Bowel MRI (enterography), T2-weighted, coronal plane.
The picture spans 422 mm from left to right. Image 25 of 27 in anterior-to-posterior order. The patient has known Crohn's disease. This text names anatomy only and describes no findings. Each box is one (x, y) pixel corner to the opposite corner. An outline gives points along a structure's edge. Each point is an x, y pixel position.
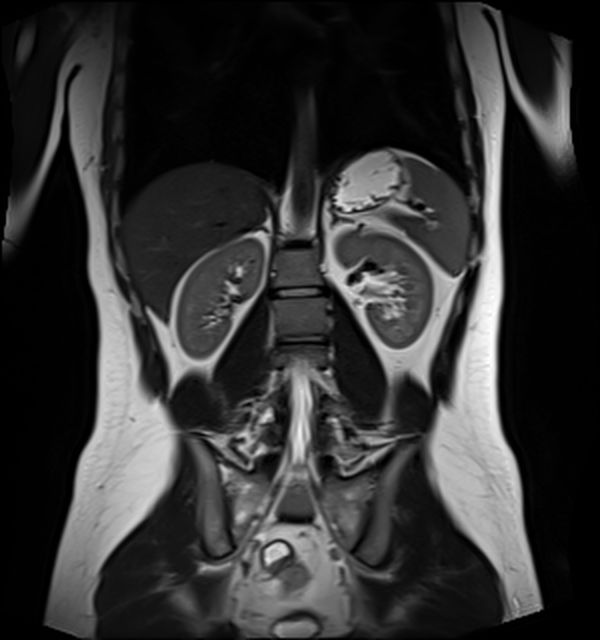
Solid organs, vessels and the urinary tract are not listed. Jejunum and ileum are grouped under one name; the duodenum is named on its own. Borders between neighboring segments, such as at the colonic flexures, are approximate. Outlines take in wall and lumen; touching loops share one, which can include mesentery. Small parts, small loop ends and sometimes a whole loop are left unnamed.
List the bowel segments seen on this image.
This slice shows the stomach on the left side, the sigmoid colon and the rectum.
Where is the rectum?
Box (270, 610) to (323, 639); box (272, 560) to (309, 591).
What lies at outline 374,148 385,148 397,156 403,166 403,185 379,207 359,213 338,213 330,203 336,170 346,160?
Stomach.
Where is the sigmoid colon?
Outline 276,538 287,540 293,546 295,559 276,565 271,570 275,576 272,577 260,567 260,548.